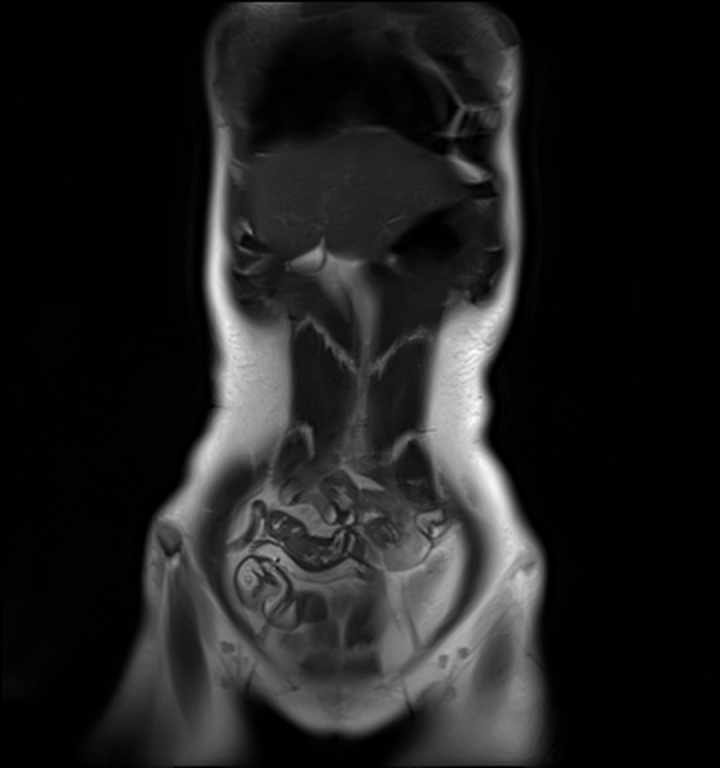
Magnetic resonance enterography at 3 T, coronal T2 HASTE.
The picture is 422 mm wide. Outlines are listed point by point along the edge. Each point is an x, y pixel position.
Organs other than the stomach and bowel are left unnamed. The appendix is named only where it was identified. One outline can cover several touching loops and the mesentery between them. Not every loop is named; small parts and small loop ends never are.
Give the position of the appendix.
Outline (256, 498) (267, 502) (269, 513) (259, 522) (255, 537) (247, 547) (237, 551) (226, 551) (226, 544) (246, 529) (250, 521) (250, 504).
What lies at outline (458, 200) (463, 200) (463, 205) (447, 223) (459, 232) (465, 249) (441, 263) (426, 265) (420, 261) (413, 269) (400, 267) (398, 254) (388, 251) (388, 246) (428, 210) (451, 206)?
Stomach.
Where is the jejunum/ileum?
Outline (322, 452) (337, 452) (341, 456) (341, 465) (319, 482) (319, 491) (337, 502) (340, 510) (357, 514) (366, 506) (377, 506) (389, 514) (392, 524) (405, 526) (412, 514) (441, 508) (451, 514) (455, 523) (433, 540) (431, 553) (415, 569) (376, 569) (369, 577) (348, 571) (329, 583) (306, 581) (286, 571) (296, 590) (319, 590) (327, 598) (327, 617) (321, 623) (302, 623) (295, 631) (286, 631) (240, 603) (234, 574) (242, 558) (252, 551) (254, 540) (270, 539) (264, 535) (264, 516) (274, 510) (299, 516) (312, 534) (329, 534) (336, 527) (328, 525) (309, 503) (282, 505) (278, 501) (282, 484) (302, 464).
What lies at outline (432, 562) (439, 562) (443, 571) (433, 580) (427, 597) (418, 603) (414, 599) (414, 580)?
Sigmoid colon.
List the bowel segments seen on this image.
The slice passes through the stomach on the left side, the jejunum/ileum on both sides, the appendix on the right side and the sigmoid colon on the left side.